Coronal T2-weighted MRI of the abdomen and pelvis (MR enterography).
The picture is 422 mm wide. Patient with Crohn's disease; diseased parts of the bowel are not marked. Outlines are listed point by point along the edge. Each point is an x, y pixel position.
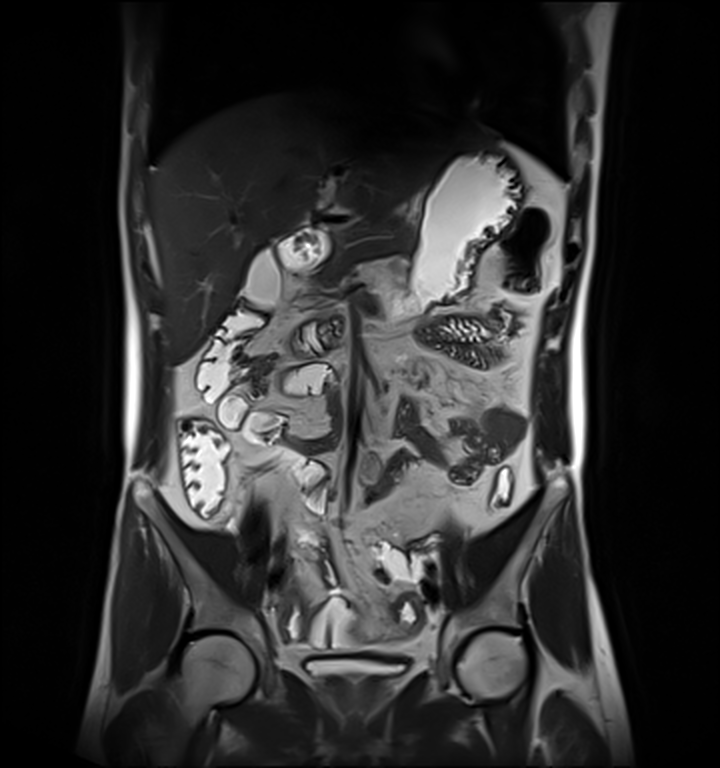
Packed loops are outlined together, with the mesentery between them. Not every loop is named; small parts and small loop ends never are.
This slice shows the stomach on both sides, the duodenum, the small intestine on both sides, the ascending colon on the right side, the transverse colon on both sides, the descending colon on the left side and the sigmoid colon.
Stomach, 2 separate parts: outline 310,224 321,226 333,238 333,255 305,277 292,275 282,267 284,250 278,240; outline 478,148 505,150 523,174 527,195 513,223 481,254 473,287 457,303 403,321 384,317 386,308 400,297 410,269 406,258 416,243 426,190 452,156.
Duodenum: outline 332,314 345,318 345,331 337,347 315,359 296,357 290,351 292,330 308,318 327,318.
Small intestine, 6 separate parts: outline 270,352 279,356 276,372 316,358 329,362 337,372 337,383 315,397 282,395 272,377 267,395 255,404 287,414 289,435 296,440 327,438 327,447 313,454 331,472 333,497 323,517 312,515 304,507 300,488 285,469 260,467 258,448 216,421 214,404 230,389 244,354 261,356; outline 300,528 313,528 327,534 341,593 361,612 361,631 369,643 353,651 332,651 292,643 282,637 280,612 290,592 297,592 310,612 330,593 322,583 316,564 296,543 296,532; outline 428,532 439,534 439,555 435,569 427,579 419,585 384,585 374,577 370,542 389,540 401,548; outline 404,590 419,594 423,600 425,625 411,639 394,637 390,613 392,602; outline 404,396 417,404 421,423 439,440 450,466 466,455 462,442 448,433 450,418 463,416 479,420 484,410 505,404 527,418 527,431 511,455 495,465 486,465 473,485 458,487 448,479 443,467 418,459 414,448 405,439 394,437 396,406; outline 450,312 485,316 492,322 499,320 502,330 519,330 503,344 505,361 480,371 416,343 412,330 418,322.
Ascending colon: outline 182,416 209,418 231,444 225,505 211,521 196,517 182,493 174,425.
Transverse colon, 3 separate parts: outline 266,244 275,250 281,272 281,297 271,321 243,348 229,389 208,405 194,387 196,364 220,320 236,305 236,292 246,281 244,272 252,256; outline 496,302 505,302 519,312 521,329 502,329 499,319 492,321 486,317 486,312; outline 526,206 539,206 547,212 551,233 539,258 541,287 535,293 522,295 502,287 504,256 498,238.
The descending colon is seen at outline 502,466 509,466 515,474 513,499 507,507 490,509 488,494 492,478.
The sigmoid colon lies at outline 398,448 411,450 417,461 403,466 397,483 383,497 366,503 368,488 386,471 388,460.